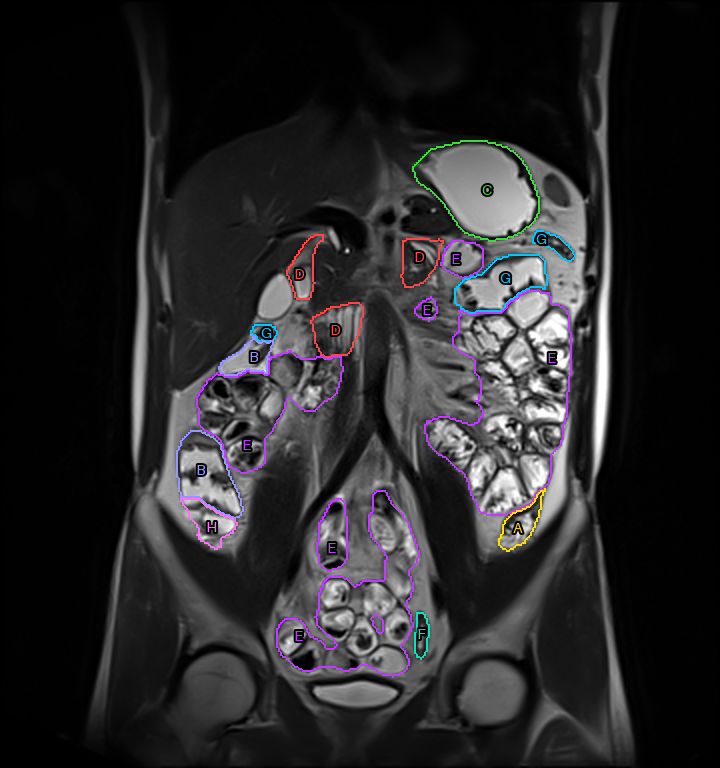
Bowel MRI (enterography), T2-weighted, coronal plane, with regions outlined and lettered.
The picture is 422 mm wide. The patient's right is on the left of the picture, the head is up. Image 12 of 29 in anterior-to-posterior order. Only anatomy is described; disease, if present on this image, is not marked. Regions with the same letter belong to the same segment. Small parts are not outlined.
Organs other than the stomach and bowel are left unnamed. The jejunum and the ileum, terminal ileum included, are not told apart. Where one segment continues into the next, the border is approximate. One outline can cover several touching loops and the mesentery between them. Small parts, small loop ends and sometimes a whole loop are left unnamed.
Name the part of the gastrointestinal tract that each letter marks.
A: descending colon
B: ascending colon
C: stomach
D: duodenum
E: jejunum/ileum
F: sigmoid colon
G: transverse colon
H: cecum